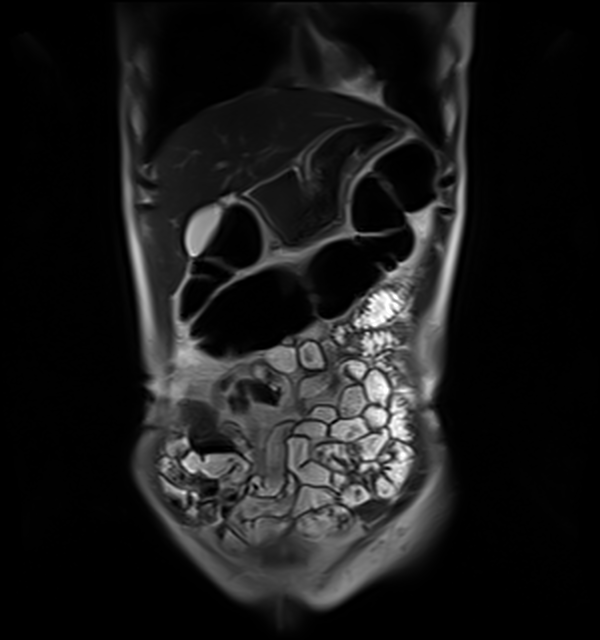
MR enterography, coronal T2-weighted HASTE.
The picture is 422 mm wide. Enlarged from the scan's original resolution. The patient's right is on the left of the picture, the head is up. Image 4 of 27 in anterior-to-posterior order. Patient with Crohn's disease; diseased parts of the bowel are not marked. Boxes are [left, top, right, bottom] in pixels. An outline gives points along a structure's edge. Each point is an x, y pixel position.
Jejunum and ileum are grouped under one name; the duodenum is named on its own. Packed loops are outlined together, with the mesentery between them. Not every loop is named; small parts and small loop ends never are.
This slice shows the stomach on both sides, the jejunum/ileum on both sides, the transverse colon on both sides and the sigmoid colon on the left side.
Bowel segments:
- Stomach: outline 374,116 397,118 405,126 405,135 376,155 349,182 345,192 343,227 337,233 295,251 272,249 270,244 277,242 278,238 249,203 238,199 238,192 288,162 299,162 304,150 324,132
- Jejunum/ileum: outline 390,282 409,286 407,305 399,314 409,326 409,335 399,351 403,354 405,373 413,386 409,407 415,430 415,463 407,481 395,495 378,497 362,505 357,510 359,517 353,518 345,533 308,539 290,531 261,545 246,545 241,551 222,549 213,525 190,525 172,513 160,491 154,462 158,444 180,419 178,404 182,400 207,404 220,422 235,422 259,456 266,434 278,422 302,417 296,409 296,398 289,387 277,405 254,401 248,395 247,409 243,413 234,413 226,396 216,389 220,378 238,366 253,362 264,350 288,338 317,340 325,336 332,324 345,320 372,290, excluding the area inside outline 318,398 325,398 327,401 322,401 321,403 310,403 312,400 317,400
- Transverse colon: outline 408,140 423,140 439,158 435,201 423,211 407,216 415,232 415,249 411,255 339,317 318,319 303,331 243,357 214,359 204,355 190,337 190,322 180,319 178,304 188,264 199,258 210,245 224,214 236,202 251,208 261,224 263,236 263,251 257,263 236,271 230,282 270,264 299,264 326,242 356,233 350,223 350,196 354,182 378,160
- Sigmoid colon: outline 386,496 391,496 395,501 381,515 376,515 373,521 366,523 358,515 368,502 378,498 383,500